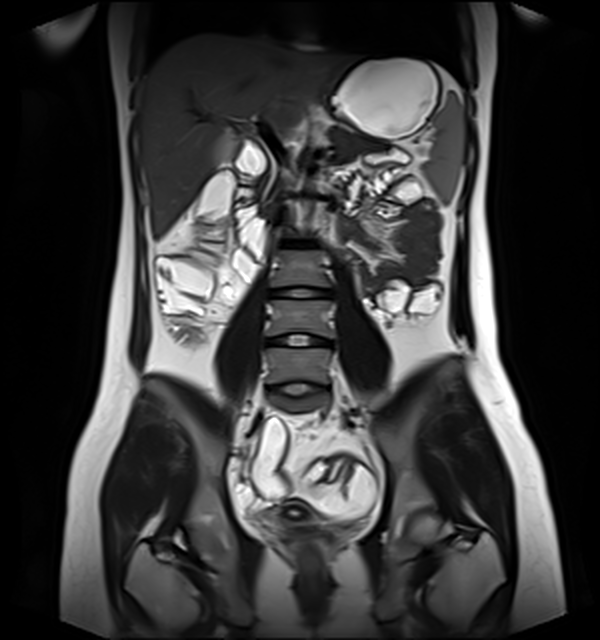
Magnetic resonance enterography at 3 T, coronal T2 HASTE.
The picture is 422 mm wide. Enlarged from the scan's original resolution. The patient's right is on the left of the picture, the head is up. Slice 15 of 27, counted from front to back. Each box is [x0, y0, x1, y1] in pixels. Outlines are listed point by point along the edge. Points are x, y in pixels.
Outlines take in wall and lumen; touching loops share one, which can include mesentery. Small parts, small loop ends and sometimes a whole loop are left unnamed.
Seen on this image: the stomach, the duodenum, the small intestine on both sides, the cecum on the right side, the ascending colon on the right side, the descending colon on the left side and the sigmoid colon on both sides.
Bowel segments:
- Stomach: box [326, 56, 441, 141]
- Duodenum: box [232, 138, 271, 267]; box [328, 168, 351, 189]
- Small intestine: outline 236,248 243,250 259,269 249,283 238,283 235,286 237,295 233,303 228,305 220,295 220,284 222,276 232,273 230,254; outline 402,166 421,182 423,193 437,206 441,218 441,255 437,271 411,290 405,309 386,327 374,319 362,303 364,292 358,264 363,260 373,268 380,258 402,259 388,239 396,224 382,221 371,211 364,211 355,219 346,217 344,188 352,175 350,168 359,168 366,176 371,176 376,170
- Cecum: box [160, 312, 205, 349]
- Ascending colon: outline 218,170 233,170 237,176 237,189 231,198 227,247 219,254 221,263 215,268 215,293 205,304 203,317 185,311 160,313 154,285 154,256 185,254 196,245 192,227 194,208 206,182
- Descending colon: box [360, 144, 413, 167]; outline 428,280 439,280 443,284 441,305 433,315 421,321 410,319 404,311 408,298 414,288
- Sigmoid colon: box [250, 416, 293, 501]; box [300, 452, 377, 517]